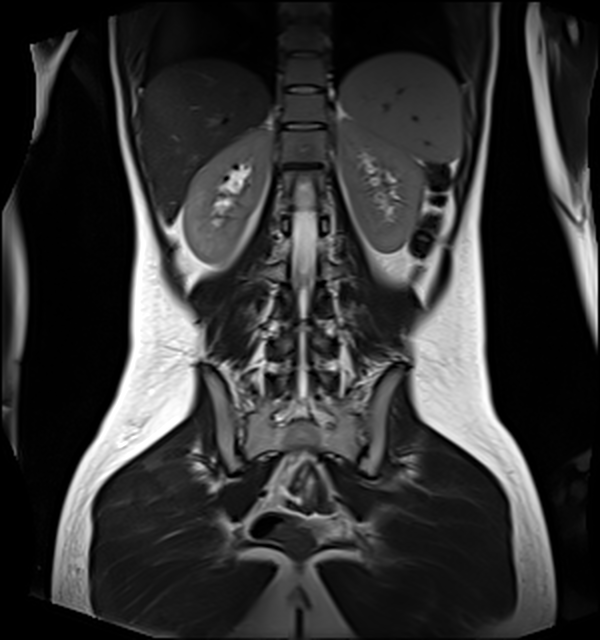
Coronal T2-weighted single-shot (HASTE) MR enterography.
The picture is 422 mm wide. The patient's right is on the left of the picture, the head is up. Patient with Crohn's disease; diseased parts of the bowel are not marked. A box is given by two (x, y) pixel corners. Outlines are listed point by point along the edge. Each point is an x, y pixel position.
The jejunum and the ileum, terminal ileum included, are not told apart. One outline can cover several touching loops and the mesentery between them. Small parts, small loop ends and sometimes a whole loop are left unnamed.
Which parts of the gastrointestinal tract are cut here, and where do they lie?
The slice passes through the descending colon on the left side, the sigmoid colon and the rectum.
Descending colon, 2 separate parts: box (408, 210)-(445, 259); box (424, 164)-(451, 207).
Sigmoid colon: outline (302, 458) (307, 458) (319, 470) (321, 483) (329, 486) (329, 499) (333, 502) (331, 515) (298, 515) (282, 505) (282, 496) (288, 493) (286, 484), minus the area inside outline (290, 494) (301, 494) (301, 501) (297, 497) (294, 497) (293, 495).
The rectum lies at outline (262, 514) (293, 516) (300, 530) (307, 528) (313, 534) (311, 553) (307, 557) (298, 557) (279, 541) (254, 539) (251, 533) (248, 535) (246, 532) (252, 531) (252, 524).